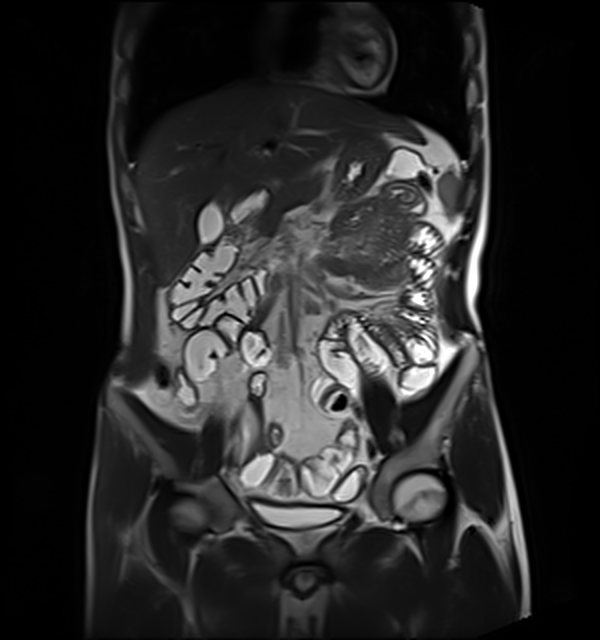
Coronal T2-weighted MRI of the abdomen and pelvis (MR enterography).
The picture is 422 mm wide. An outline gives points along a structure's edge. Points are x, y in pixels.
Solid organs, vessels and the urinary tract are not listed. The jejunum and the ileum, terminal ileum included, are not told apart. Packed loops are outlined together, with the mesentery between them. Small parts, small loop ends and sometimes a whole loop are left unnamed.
This slice shows the stomach on both sides, the duodenum on the right side, the small intestine on both sides, the transverse colon on both sides, the descending colon on the left side and the sigmoid colon on the left side.
{"stomach": "outline 258,188 269,190 269,201 261,211 246,213 242,209 242,198; outline 360,134 381,138 385,146 383,165 371,189 351,199 338,199 332,193 338,156 346,142", "duodenum": "outline 238,202 241,202 241,209 245,210 247,217 243,223 236,225 230,219 230,208", "small intestine": "outline 264,296 271,298 271,309 261,329 269,340 273,357 263,368 267,374 263,421 260,423 248,401 248,376 252,368 242,361 237,351 219,360 217,369 197,386 199,401 195,409 186,411 174,397 174,374 182,363 182,346 186,338 211,328 224,314 240,322 249,322; outline 346,418 351,418 357,426 359,445 351,467 329,495 319,499 306,497 278,501 268,497 261,487 246,489 240,483 240,466 258,436 265,434 272,422 283,428 283,439 273,451 301,462 333,444; outline 386,182 415,184 427,200 427,211 419,219 433,224 443,236 433,286 439,349 435,361 412,363 389,375 364,375 359,397 351,409 330,415 312,403 308,393 312,380 324,373 316,357 316,342 326,322 342,310 367,312 376,318 385,318 396,303 400,290 376,291 360,285 353,277 332,275 320,265 320,258 322,254 346,260 365,258 378,249 380,240 373,229 358,229 332,237 330,222 344,204 355,204 375,196", "transverse colon": "outline 226,226 239,228 241,245 233,269 217,284 213,293 219,294 230,284 258,270 265,270 263,293 249,321 224,313 205,329 195,333 184,331 168,317 166,292 186,271 196,254 213,244; outline 398,146 411,148 421,154 427,166 427,177 414,183 394,181 384,175 388,156", "descending colon": "outline 426,364 437,366 433,383 419,393 402,395 398,387 398,374 406,366", "sigmoid colon": "outline 358,464 367,468 363,491 351,503 336,503 330,495 332,490 342,476"}